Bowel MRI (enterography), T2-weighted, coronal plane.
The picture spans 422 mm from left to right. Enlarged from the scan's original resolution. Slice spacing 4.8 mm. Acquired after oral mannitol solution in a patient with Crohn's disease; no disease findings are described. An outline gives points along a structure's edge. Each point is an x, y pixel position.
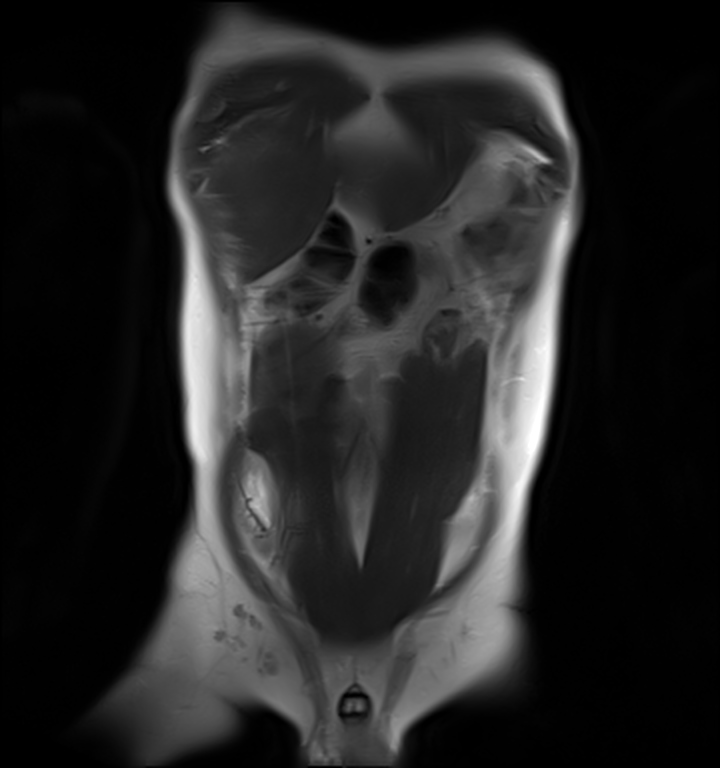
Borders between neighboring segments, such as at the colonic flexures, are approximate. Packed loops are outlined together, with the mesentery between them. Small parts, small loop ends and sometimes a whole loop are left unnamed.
Seen on this image: the small intestine on the right side and the transverse colon.
Small intestine: outline (248, 470) (261, 470) (271, 490) (273, 527) (265, 533) (256, 533) (246, 515) (242, 478).
The transverse colon lies in 2 separate regions: outline (332, 210) (341, 212) (353, 230) (355, 261) (343, 281) (324, 281) (302, 263) (304, 250) (312, 243) (324, 216); outline (388, 242) (405, 242) (411, 248) (413, 285) (409, 297) (396, 301) (389, 310) (389, 319) (384, 321) (360, 305) (358, 294) (366, 277) (368, 256).